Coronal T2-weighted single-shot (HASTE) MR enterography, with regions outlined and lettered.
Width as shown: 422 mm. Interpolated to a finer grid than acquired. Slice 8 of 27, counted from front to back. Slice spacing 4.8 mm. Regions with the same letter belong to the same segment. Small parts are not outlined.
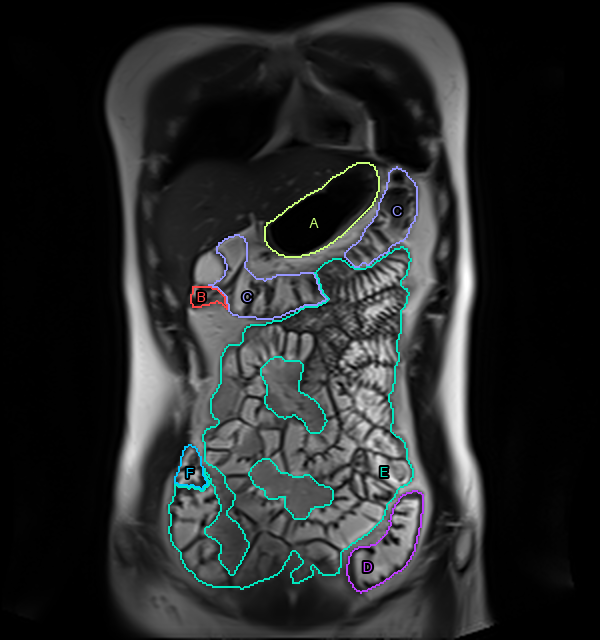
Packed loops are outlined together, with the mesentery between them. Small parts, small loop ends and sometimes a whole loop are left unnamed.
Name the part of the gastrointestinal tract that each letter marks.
A: stomach
B: ascending colon
C: transverse colon
D: sigmoid colon
E: small intestine
F: cecum